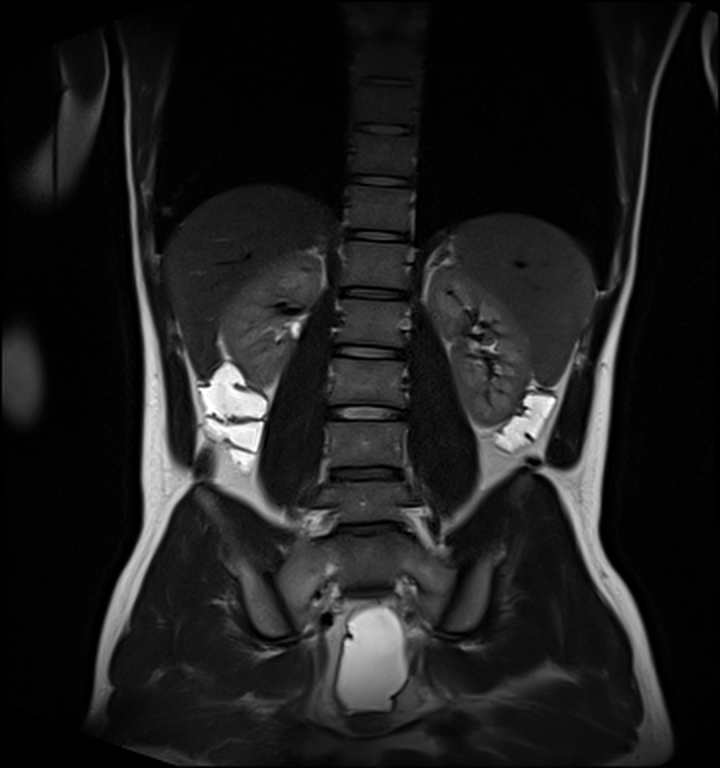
Coronal T2-weighted MRI of the abdomen and pelvis (MR enterography).
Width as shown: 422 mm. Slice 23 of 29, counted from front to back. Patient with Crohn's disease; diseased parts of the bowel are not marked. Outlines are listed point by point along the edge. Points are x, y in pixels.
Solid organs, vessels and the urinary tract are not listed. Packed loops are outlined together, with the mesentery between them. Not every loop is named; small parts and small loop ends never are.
{"ascending colon": "outline 224,356 229,356 249,385 261,390 269,400 259,449 247,471 230,459 221,443 208,439 202,431 198,384 212,375", "descending colon": "outline 530,386 551,390 557,396 555,409 541,435 529,447 511,455 502,453 492,445 492,432 518,409 524,390", "sigmoid colon": "outline 372,602 393,606 401,618 403,633 387,623 348,619 354,610", "rectum": "outline 346,620 377,622 399,630 405,636 413,666 409,683 389,716 387,729 373,737 352,733 332,697"}